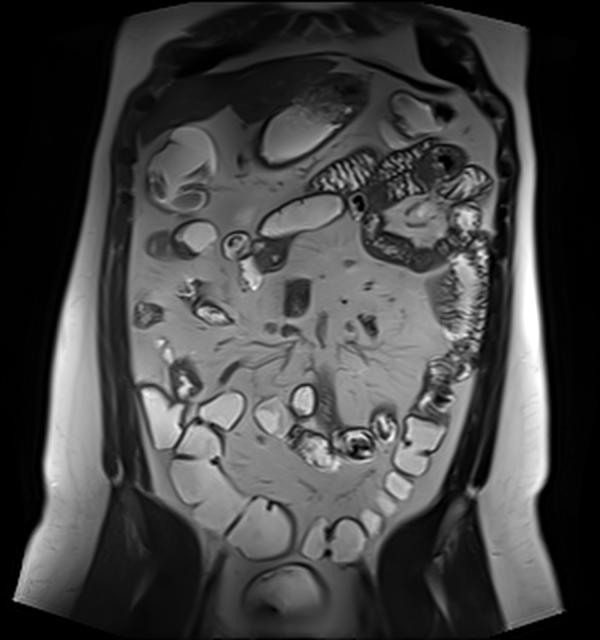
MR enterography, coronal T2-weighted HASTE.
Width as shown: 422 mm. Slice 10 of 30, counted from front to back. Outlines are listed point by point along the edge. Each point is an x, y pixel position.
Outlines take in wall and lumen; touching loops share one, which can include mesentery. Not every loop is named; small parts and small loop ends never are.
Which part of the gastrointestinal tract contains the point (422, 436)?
Descending colon.
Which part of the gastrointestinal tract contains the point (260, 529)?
Sigmoid colon.
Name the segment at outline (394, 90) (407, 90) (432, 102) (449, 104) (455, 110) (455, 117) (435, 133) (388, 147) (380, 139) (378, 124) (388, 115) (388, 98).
Transverse colon.
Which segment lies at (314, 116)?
Stomach.
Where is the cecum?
Outline (140, 384) (157, 384) (170, 396) (189, 404) (183, 433) (175, 449) (156, 451) (150, 445) (136, 395).
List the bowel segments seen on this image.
The slice passes through the stomach, the jejunum/ileum on both sides of the midline, the cecum on the patient's right, the transverse colon on both sides of the midline, the descending colon on the patient's left and the sigmoid colon on both sides of the midline.